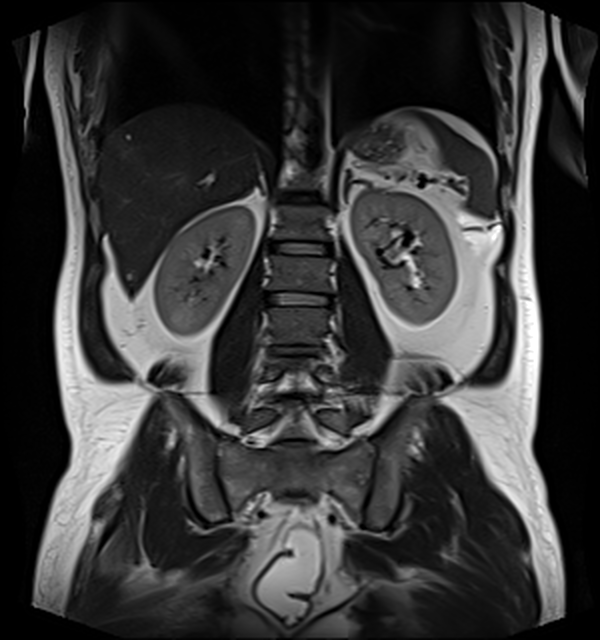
Coronal T2-weighted MRI of the abdomen and pelvis (MR enterography).
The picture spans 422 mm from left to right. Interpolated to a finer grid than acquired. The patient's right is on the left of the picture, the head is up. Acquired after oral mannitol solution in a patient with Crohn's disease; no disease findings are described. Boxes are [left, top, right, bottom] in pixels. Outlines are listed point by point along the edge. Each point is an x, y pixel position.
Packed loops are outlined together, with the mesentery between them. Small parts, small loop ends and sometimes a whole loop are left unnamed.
Seen on this image: the stomach on the patient's left, the descending colon on the patient's left and the rectum.
The stomach lies at box [350, 124, 405, 165].
The descending colon lies at box [456, 212, 501, 251].
The rectum lies at box [250, 522, 325, 629].